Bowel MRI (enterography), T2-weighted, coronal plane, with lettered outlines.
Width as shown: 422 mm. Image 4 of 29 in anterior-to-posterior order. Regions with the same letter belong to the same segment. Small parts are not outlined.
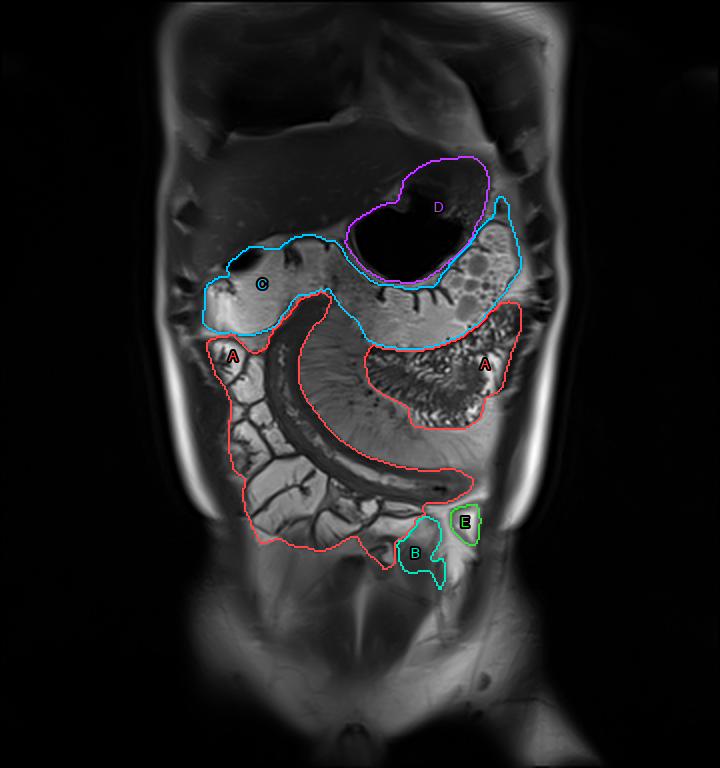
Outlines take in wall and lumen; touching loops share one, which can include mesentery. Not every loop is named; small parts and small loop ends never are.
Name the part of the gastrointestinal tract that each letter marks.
A: jejunum/ileum
B: sigmoid colon
C: transverse colon
D: stomach
E: descending colon